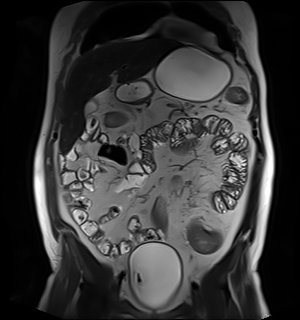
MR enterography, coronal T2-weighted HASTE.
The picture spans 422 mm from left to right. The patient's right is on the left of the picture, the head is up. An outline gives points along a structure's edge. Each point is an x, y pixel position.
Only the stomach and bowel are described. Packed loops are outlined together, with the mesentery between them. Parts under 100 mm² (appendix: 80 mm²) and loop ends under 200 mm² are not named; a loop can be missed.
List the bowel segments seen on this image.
This slice shows the stomach on both sides of the midline, the small intestine on both sides of the midline, the transverse colon on both sides of the midline, the descending colon to the left of the midline and the sigmoid colon.
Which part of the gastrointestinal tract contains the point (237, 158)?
Small intestine.
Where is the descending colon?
Outline 247,92 249,94 248,95 248,98 251,102 250,103 246,103 245,104 237,104 240,102 241,102 245,98 245,97 247,94.
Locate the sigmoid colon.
Outline 158,195 164,201 166,207 168,227 164,230 159,229 151,218 151,207; outline 192,216 197,217 207,231 213,232 216,230 221,234 222,242 215,251 209,254 196,252 188,243 186,238 186,222.
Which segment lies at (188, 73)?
Stomach.
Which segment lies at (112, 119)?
Transverse colon.